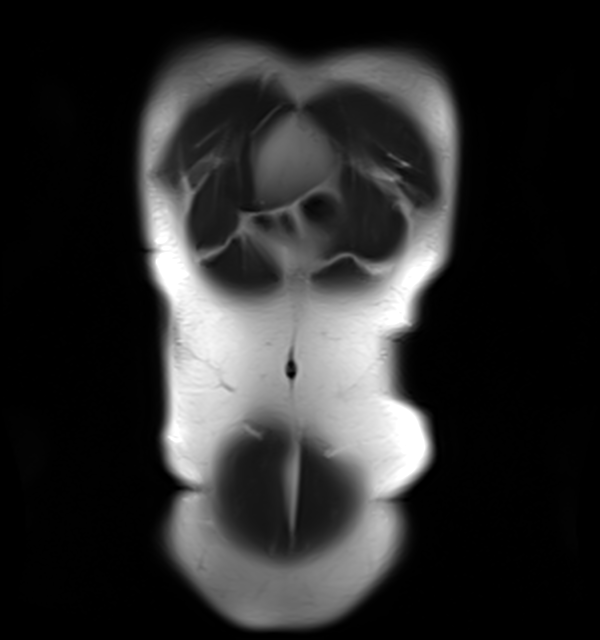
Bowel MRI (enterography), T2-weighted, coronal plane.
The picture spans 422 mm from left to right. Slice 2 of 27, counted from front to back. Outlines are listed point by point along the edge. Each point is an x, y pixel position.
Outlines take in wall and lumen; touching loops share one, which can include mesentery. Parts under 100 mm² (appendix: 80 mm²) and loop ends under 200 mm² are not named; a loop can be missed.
This slice shows the transverse colon.
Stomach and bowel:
- Transverse colon: outline (280, 214) (289, 214) (291, 216) (291, 219) (293, 220) (293, 231) (286, 231) (281, 225) (276, 225) (269, 231) (264, 231) (263, 229) (258, 229) (254, 225) (254, 218) (256, 216) (271, 216) (272, 218) (277, 218); outline (316, 192) (329, 194) (335, 200) (335, 215) (325, 227) (310, 225) (300, 213) (300, 202)